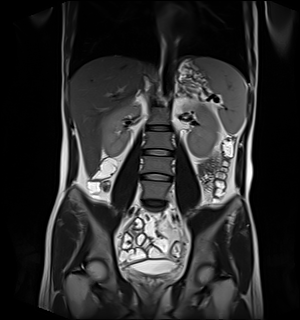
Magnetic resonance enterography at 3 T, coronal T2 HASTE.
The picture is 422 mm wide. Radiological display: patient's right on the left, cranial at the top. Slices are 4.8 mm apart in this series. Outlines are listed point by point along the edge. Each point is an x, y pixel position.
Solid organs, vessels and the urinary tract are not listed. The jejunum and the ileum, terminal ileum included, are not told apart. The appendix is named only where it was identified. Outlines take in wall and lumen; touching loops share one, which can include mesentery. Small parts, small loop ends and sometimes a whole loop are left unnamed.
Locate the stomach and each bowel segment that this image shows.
This slice shows the stomach on the patient's left, the small intestine on both sides of the midline, the ascending colon on the patient's right, the descending colon on the patient's left and the sigmoid colon on the patient's left.
The stomach occupies outline 186,58 191,59 205,77 206,83 202,87 192,86 187,81 184,81 182,84 178,83 178,65.
Small intestine, 3 separate parts: outline 102,179 108,179 111,182 111,187 108,192 102,192 101,190 103,188 100,185 100,181; outline 142,211 147,212 157,220 157,230 170,243 169,251 159,258 146,257 132,262 120,261 119,252 121,249 123,233 126,230 127,225, minus the area inside outline 134,240 134,243 137,246 134,246 133,245 133,241; outline 216,152 221,157 221,160 218,169 214,173 214,188 213,194 212,195 208,192 204,191 202,183 198,176 197,166 200,162 207,159.
Ascending colon: outline 105,156 115,158 117,161 117,166 116,170 109,179 102,178 99,181 100,192 98,194 91,190 88,190 86,183 88,179 96,172 101,160.
Descending colon: outline 226,134 236,137 234,155 229,161 227,176 225,180 225,192 219,201 212,201 215,188 215,173 219,169 222,160 220,144.
The sigmoid colon lies at outline 176,240 181,243 181,252 179,257 174,257 168,253 170,251 171,245.